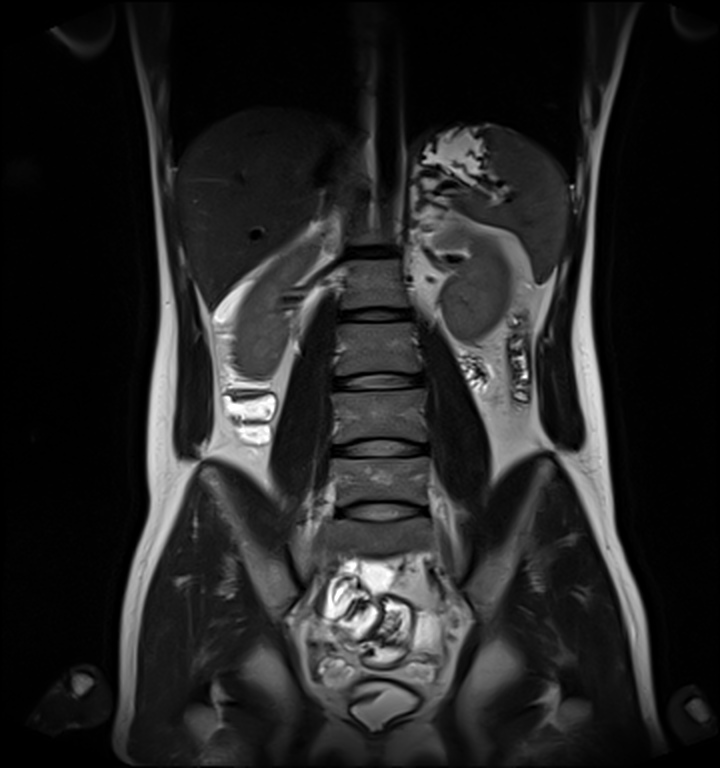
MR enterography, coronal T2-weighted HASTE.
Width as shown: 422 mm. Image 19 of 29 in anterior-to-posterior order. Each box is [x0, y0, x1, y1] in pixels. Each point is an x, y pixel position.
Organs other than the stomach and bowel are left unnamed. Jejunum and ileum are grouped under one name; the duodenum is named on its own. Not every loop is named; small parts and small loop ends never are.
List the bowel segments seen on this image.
This slice shows the stomach on the left side, the jejunum/ileum, the ascending colon on the right side, the descending colon on the left side, the sigmoid colon and the rectum.
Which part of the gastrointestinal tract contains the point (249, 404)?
Ascending colon.
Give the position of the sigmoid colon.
Box [374, 594, 441, 651].
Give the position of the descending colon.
Box [506, 312, 531, 407].
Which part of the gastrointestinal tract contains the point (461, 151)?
Stomach.